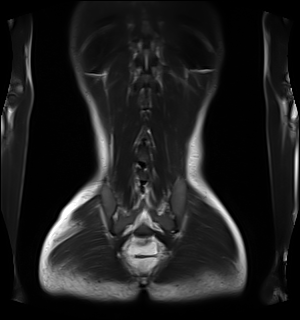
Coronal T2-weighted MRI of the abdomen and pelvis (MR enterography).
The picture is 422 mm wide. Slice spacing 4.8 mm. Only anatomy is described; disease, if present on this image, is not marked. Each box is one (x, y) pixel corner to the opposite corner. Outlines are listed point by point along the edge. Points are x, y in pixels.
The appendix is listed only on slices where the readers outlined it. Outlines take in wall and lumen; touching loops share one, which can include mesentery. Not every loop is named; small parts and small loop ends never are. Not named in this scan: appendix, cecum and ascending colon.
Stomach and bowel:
- Rectum: box (125, 241) to (158, 273)